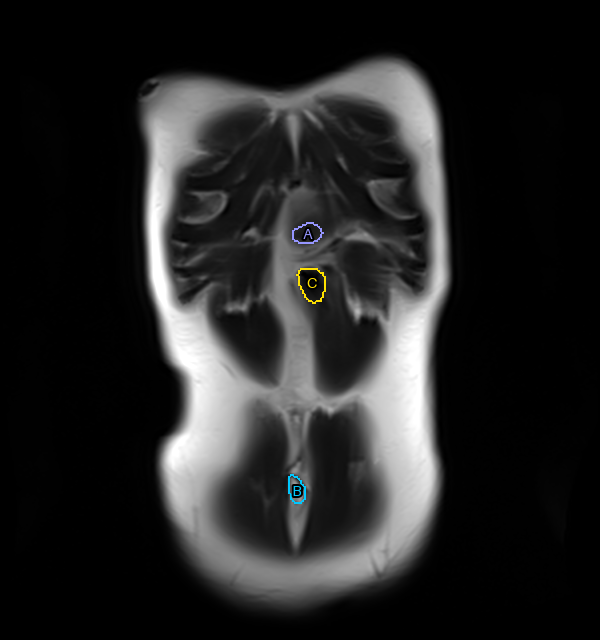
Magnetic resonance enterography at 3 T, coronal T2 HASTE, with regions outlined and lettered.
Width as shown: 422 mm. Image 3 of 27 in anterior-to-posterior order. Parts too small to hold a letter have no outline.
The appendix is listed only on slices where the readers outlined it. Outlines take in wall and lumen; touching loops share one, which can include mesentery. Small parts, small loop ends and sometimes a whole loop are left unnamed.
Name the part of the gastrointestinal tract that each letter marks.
A: stomach
B: small intestine
C: transverse colon